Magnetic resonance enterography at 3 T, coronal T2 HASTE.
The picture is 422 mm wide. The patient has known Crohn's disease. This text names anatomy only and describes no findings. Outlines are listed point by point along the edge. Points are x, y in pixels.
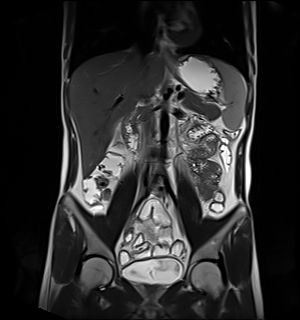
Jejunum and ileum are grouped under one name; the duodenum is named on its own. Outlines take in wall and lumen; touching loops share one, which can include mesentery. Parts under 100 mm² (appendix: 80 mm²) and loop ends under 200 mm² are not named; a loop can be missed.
This slice shows the stomach on the left side, the duodenum on both sides, the small bowel on both sides, the cecum on the right side, the ascending colon on the right side, the transverse colon on the left side, the descending colon on the left side and the sigmoid colon on the left side.
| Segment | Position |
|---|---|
| stomach | outline (190, 55) (207, 61) (219, 72) (222, 83) (219, 94) (216, 97) (209, 97) (206, 100) (203, 100) (195, 92) (176, 78) (174, 74) (176, 66) |
| duodenum | outline (136, 105) (139, 106) (139, 117) (136, 121) (137, 131) (141, 140) (141, 145) (137, 152) (134, 154) (127, 149) (125, 142) (122, 138) (121, 125) (122, 120) (134, 109); outline (186, 118) (187, 120) (187, 126) (181, 134) (178, 134) (178, 122) (180, 119) (184, 121) |
| small bowel | outline (98, 173) (101, 173) (106, 178) (109, 179) (108, 188) (110, 190) (110, 197) (107, 200) (104, 200) (101, 197) (102, 191) (104, 190) (99, 187) (96, 182) (96, 175); outline (151, 198) (159, 200) (171, 218) (172, 241) (170, 251) (166, 255) (161, 256) (150, 256) (145, 258) (132, 257) (128, 263) (123, 265) (119, 261) (119, 252) (121, 250) (126, 250) (132, 257) (134, 252) (132, 244) (138, 233) (142, 233) (144, 240) (149, 242) (152, 245) (155, 245) (158, 242) (157, 236) (154, 232) (156, 225) (150, 217) (141, 222) (134, 222) (143, 204); outline (130, 227) (133, 227) (133, 236) (128, 243) (125, 243) (123, 240) (123, 236) (125, 231); outline (191, 115) (203, 116) (206, 121) (214, 127) (211, 131) (215, 134) (221, 143) (218, 147) (219, 150) (212, 157) (214, 160) (219, 163) (222, 169) (220, 181) (212, 197) (206, 202) (201, 199) (198, 189) (195, 185) (195, 181) (185, 160) (186, 153) (181, 147) (183, 143) (189, 142) (187, 131) (191, 124) (188, 123) (187, 117) |
| cecum | outline (85, 177) (94, 178) (97, 186) (101, 190) (100, 197) (103, 204) (103, 208) (97, 213) (92, 211) (91, 207) (84, 199) (82, 180) |
| ascending colon | outline (117, 131) (119, 132) (119, 138) (123, 146) (124, 163) (121, 171) (115, 176) (108, 176) (101, 172) (98, 172) (95, 177) (89, 176) (95, 166) (103, 158) (105, 153) (113, 144) |
| transverse colon | outline (215, 129) (219, 131) (228, 139) (231, 153) (228, 171) (226, 171) (223, 168) (223, 164) (219, 154) (220, 146) (222, 144) (221, 136) (215, 133) |
| descending colon | outline (219, 189) (222, 191) (225, 199) (222, 201) (214, 201) (214, 194); outline (239, 128) (240, 129) (240, 132) (237, 137) (229, 141) (229, 139) (226, 137) (223, 132) (223, 129) (234, 131) |
| sigmoid colon | outline (177, 239) (183, 241) (185, 252) (180, 256) (175, 256) (170, 253) (168, 254) (171, 251) (172, 242); outline (213, 201) (224, 201) (223, 210) (214, 215) (209, 213) (209, 205) |